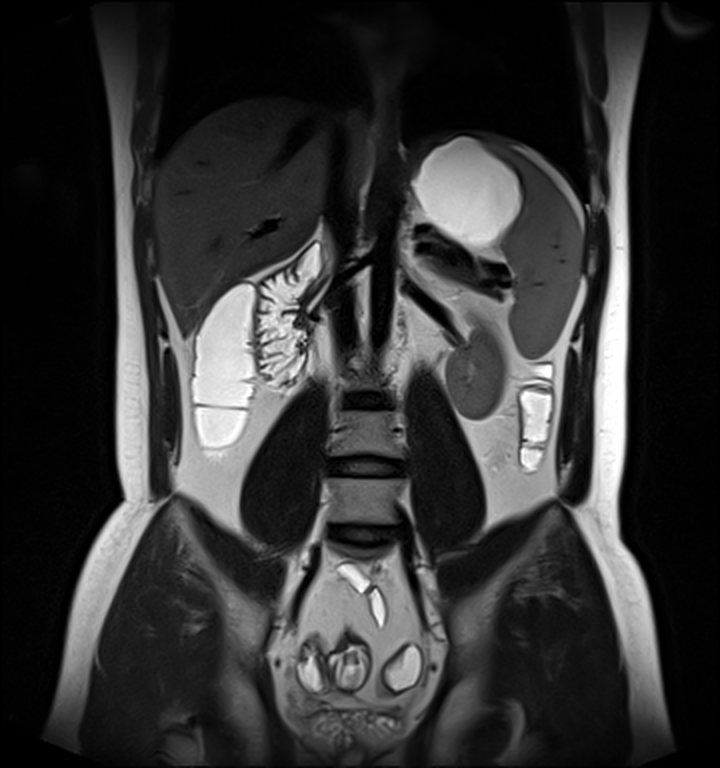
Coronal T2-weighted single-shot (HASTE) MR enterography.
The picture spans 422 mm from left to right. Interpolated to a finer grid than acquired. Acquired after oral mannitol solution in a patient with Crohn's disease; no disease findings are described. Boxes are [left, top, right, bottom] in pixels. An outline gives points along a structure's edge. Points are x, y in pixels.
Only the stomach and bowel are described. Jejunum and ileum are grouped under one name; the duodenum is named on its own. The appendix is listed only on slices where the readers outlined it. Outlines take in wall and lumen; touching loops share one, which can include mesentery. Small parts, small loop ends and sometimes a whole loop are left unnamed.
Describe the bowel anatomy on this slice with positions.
Seen on this image: the stomach on the patient's left, the duodenum, the small intestine, the ascending colon on the patient's right, the descending colon on the patient's left and the sigmoid colon.
The stomach is seen at box [408, 134, 525, 251].
Duodenum: box [254, 240, 325, 391].
The small intestine lies at box [294, 624, 373, 695].
The ascending colon is seen at box [190, 280, 257, 459].
The descending colon lies at box [516, 360, 555, 473].
The sigmoid colon appears in 2 parts: outline 342,560 351,560 383,592 385,623 381,627 368,615 366,592 350,587 334,569 334,564; box [376, 642, 423, 695].